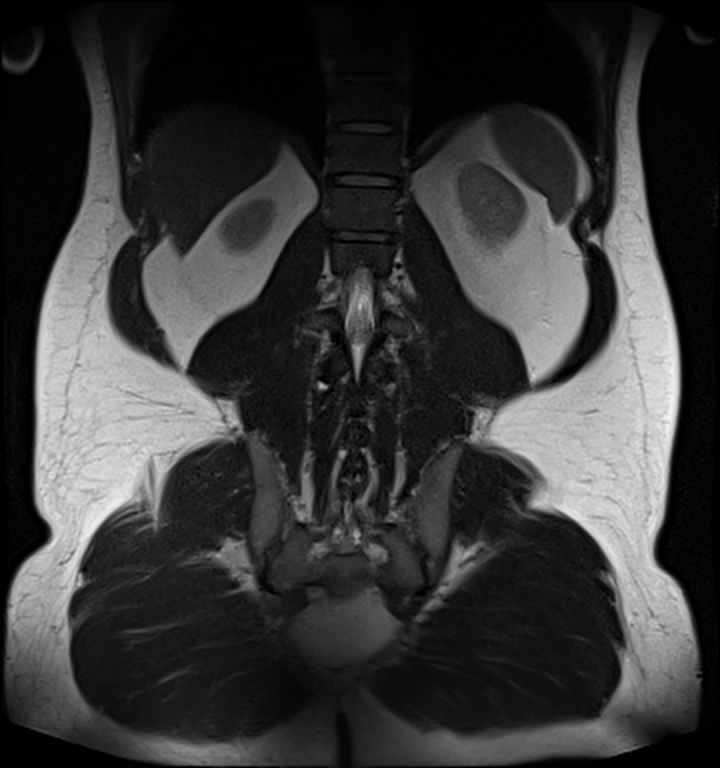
MR enterography, coronal T2-weighted HASTE.
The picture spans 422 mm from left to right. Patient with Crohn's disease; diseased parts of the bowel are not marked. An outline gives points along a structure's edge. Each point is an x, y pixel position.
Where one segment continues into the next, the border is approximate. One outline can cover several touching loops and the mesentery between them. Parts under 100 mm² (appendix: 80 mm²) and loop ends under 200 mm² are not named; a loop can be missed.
This image shows no part of the stomach, small intestine, colon or rectum.